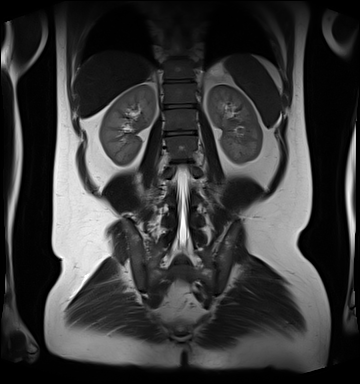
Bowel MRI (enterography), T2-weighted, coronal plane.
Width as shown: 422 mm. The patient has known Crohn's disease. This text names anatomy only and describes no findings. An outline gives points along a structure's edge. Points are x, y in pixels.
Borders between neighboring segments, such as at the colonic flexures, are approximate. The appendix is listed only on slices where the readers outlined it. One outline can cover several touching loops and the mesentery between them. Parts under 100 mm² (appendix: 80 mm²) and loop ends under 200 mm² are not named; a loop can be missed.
The slice passes through the stomach to the left of the midline.
{"stomach": "outline (218, 62) (222, 63) (223, 72) (220, 74) (210, 73) (209, 69)"}